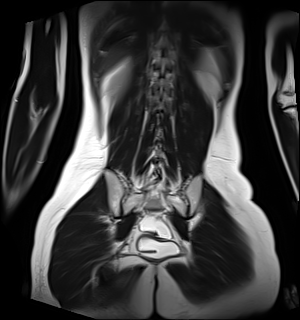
Bowel MRI (enterography), T2-weighted, coronal plane.
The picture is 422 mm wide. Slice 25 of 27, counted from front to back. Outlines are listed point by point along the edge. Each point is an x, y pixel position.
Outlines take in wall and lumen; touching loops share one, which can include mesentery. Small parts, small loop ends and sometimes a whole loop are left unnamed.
This slice shows the sigmoid colon and the rectum.
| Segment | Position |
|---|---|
| sigmoid colon | outline 145,215 158,216 167,224 166,223 163,229 159,232 141,231 138,228 138,223 |
| rectum | outline 166,224 171,230 172,239 180,248 179,253 175,256 159,259 142,256 135,246 138,237 142,234 159,233 164,229 |